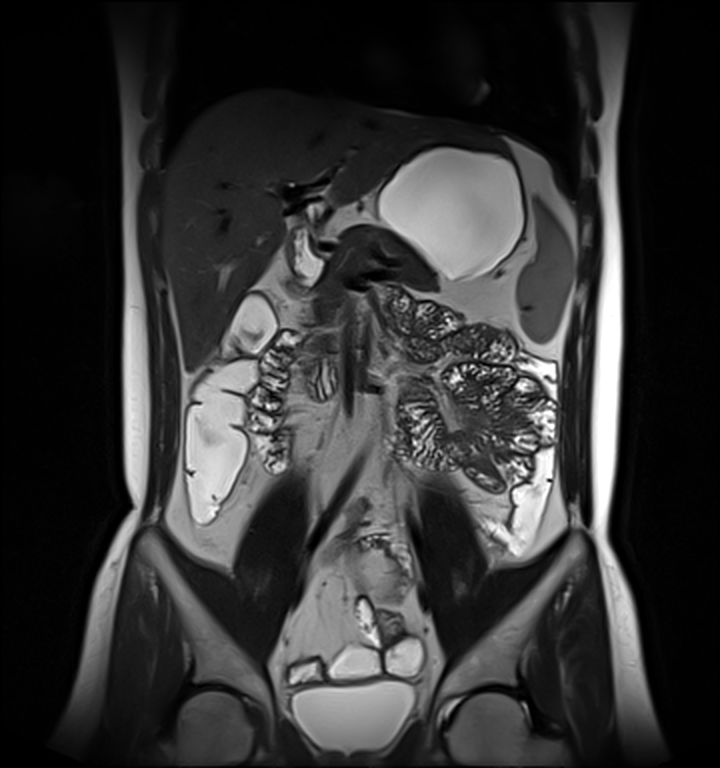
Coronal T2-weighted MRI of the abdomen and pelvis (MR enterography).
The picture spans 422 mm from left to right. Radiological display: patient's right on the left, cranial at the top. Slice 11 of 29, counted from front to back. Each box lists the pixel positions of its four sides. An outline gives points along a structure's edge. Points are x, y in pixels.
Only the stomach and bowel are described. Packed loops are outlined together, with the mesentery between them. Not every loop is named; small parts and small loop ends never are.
The slice passes through the stomach, the duodenum, the small bowel on both sides, the ascending colon on the right side, the descending colon on the left side and the sigmoid colon.
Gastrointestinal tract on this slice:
- Stomach: box left=374, top=144, right=527, bottom=281
- Duodenum: box left=286, top=226, right=327, bottom=293; box left=300, top=354, right=339, bottom=401; outline (390, 288) (393, 295) (391, 303) (387, 306) (387, 313) (395, 318) (403, 330) (403, 335) (395, 351) (391, 355) (384, 355) (380, 347) (380, 338) (386, 329) (384, 312)
- Small bowel: outline (282, 328) (291, 328) (303, 336) (303, 351) (285, 396) (285, 405) (291, 412) (287, 421) (295, 428) (291, 463) (281, 475) (272, 475) (262, 467) (246, 431) (246, 400) (258, 381) (258, 358); outline (358, 594) (365, 594) (378, 610) (399, 612) (403, 618) (405, 633) (379, 650) (385, 658) (381, 675) (345, 683) (306, 683) (290, 689) (282, 679) (282, 670) (290, 660) (319, 654) (329, 662) (344, 642) (364, 641) (354, 615); outline (370, 534) (395, 536) (400, 544) (407, 544) (411, 548) (415, 577) (407, 595) (399, 603) (378, 601) (378, 598) (392, 587) (392, 582) (402, 567) (401, 563) (383, 549) (366, 547) (353, 560) (353, 567) (367, 576) (365, 591) (360, 591) (352, 583) (346, 571) (344, 554) (348, 544) (357, 544); outline (392, 284) (401, 286) (416, 300) (435, 300) (461, 312) (470, 324) (483, 322) (507, 328) (519, 344) (513, 354) (515, 367) (557, 400) (557, 439) (540, 445) (531, 454) (525, 471) (510, 481) (503, 493) (482, 491) (461, 471) (428, 471) (398, 463) (392, 457) (386, 438) (396, 423) (396, 402) (406, 382) (420, 374) (436, 377) (433, 367) (410, 361) (402, 349) (404, 330) (388, 313) (394, 299), minus the area inside outline (440, 394) (443, 394) (447, 398) (447, 403) (449, 404) (449, 413) (451, 414) (451, 419) (453, 420) (453, 427) (448, 425) (448, 422) (444, 419) (444, 414) (440, 409) (440, 400) (438, 399)
- Ascending colon: outline (246, 292) (261, 292) (267, 298) (277, 320) (277, 331) (269, 347) (257, 358) (257, 381) (245, 400) (245, 431) (251, 440) (249, 457) (217, 517) (207, 527) (198, 527) (188, 511) (182, 483) (184, 408) (190, 399) (192, 382) (218, 355) (222, 330)
- Descending colon: outline (544, 444) (555, 444) (557, 461) (549, 505) (538, 525) (525, 513) (512, 511) (508, 490) (526, 471) (532, 454); outline (520, 348) (557, 362) (559, 399) (550, 397) (539, 381) (516, 367) (514, 354)
- Sigmoid colon: outline (358, 498) (369, 500) (371, 507) (359, 518) (353, 537) (339, 548) (339, 555) (331, 563) (326, 561) (320, 565) (318, 558) (336, 534) (344, 533) (346, 510); outline (406, 630) (425, 642) (427, 659) (413, 679) (402, 681) (382, 675) (386, 658) (380, 650) (403, 636); box left=482, top=510, right=539, bottom=555